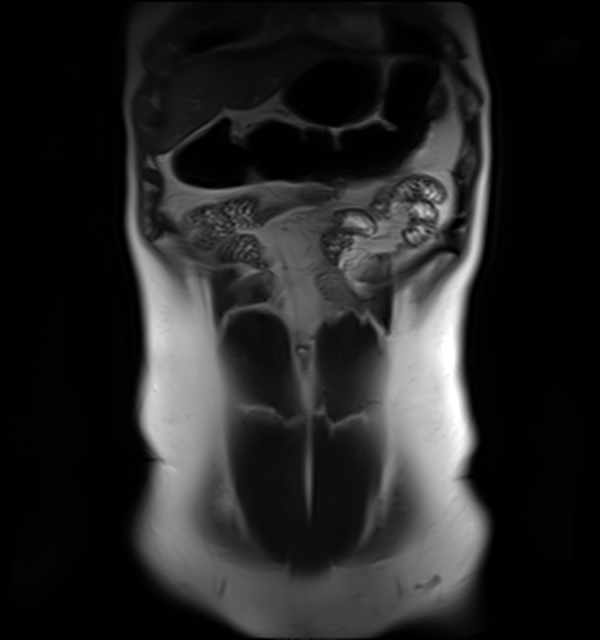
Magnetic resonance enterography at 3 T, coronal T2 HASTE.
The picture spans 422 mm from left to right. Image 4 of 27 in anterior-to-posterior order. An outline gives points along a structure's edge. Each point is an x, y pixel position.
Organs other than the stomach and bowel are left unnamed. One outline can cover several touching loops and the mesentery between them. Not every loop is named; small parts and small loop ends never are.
The slice passes through the stomach, the small intestine on both sides of the midline, the transverse colon on both sides of the midline and the descending colon on the patient's left.
The stomach lies at outline 338,44 365,46 379,58 383,73 379,78 377,107 371,115 347,125 310,125 284,109 280,103 280,90 292,77 296,66 308,56 325,52.
Small intestine, 2 separate parts: outline 230,198 251,200 257,227 244,229 239,223 235,227 261,244 269,269 250,267 245,263 222,263 211,253 198,251 186,239 184,218 190,210 200,204; outline 410,174 429,174 439,180 445,190 445,199 435,206 437,219 431,222 431,235 425,243 406,245 402,239 410,219 410,204 402,199 393,206 387,219 377,220 377,229 371,235 358,235 349,251 341,252 337,265 326,261 322,238 334,225 334,212 346,208 365,210 382,188.
The transverse colon lies at outline 406,50 429,54 437,66 439,79 429,100 433,125 421,147 389,175 376,177 365,185 322,187 313,179 298,179 241,189 190,187 174,177 174,170 170,167 172,152 218,118 231,118 232,134 239,134 264,118 281,118 296,126 323,126 326,130 345,130 354,124 375,120 380,115 380,104 384,99 388,66.
The descending colon is seen at outline 440,78 443,78 449,92 449,109 434,121 430,100.